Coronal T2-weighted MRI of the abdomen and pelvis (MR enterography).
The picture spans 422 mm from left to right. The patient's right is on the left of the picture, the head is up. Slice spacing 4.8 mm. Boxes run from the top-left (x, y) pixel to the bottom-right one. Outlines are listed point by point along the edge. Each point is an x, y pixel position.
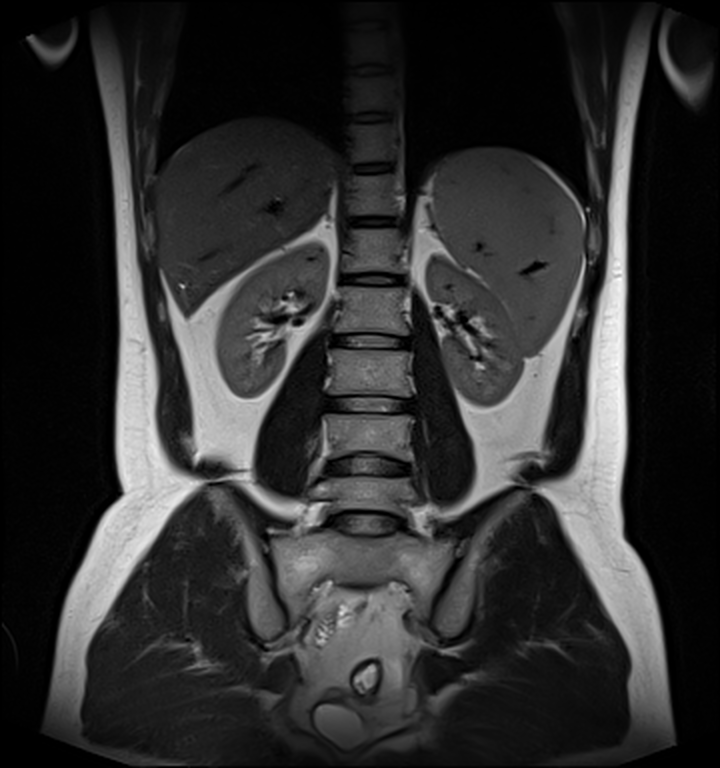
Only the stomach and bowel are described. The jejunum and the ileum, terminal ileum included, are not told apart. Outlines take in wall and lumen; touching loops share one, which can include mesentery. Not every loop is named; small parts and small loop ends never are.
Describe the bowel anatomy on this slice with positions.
This slice shows the small intestine (jejunum and ileum) and the rectum.
Small intestine (jejunum and ileum): outline 340,606 345,606 349,610 347,621 343,625 336,627 323,645 316,645 314,643 316,626 320,622 331,622 336,617 336,612.
The rectum is seen at outline 366,658 377,658 383,664 383,687 379,697 371,705 358,703 351,697 346,697 343,703 367,720 371,741 353,753 342,753 314,733 310,725 310,708 332,686 349,692 350,670.